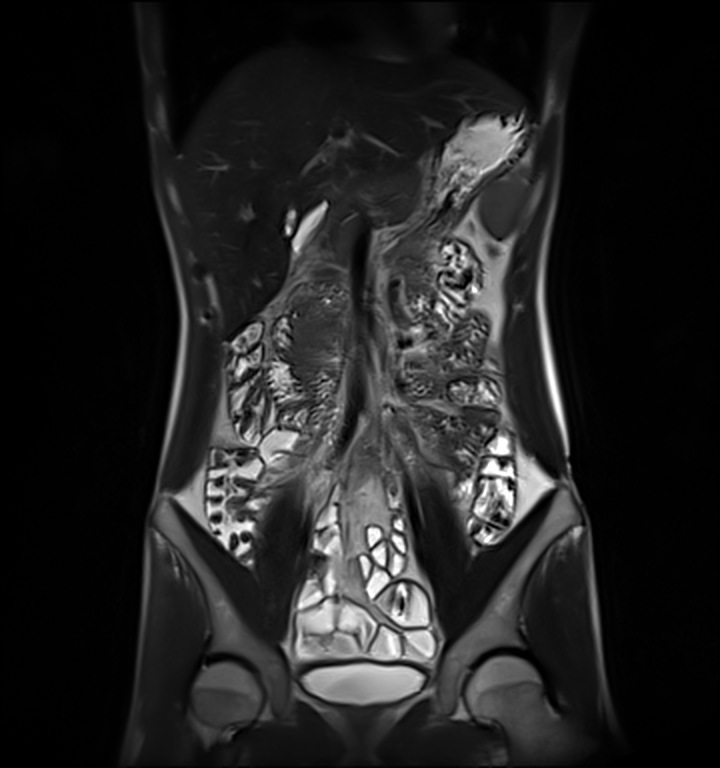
Magnetic resonance enterography at 3 T, coronal T2 HASTE.
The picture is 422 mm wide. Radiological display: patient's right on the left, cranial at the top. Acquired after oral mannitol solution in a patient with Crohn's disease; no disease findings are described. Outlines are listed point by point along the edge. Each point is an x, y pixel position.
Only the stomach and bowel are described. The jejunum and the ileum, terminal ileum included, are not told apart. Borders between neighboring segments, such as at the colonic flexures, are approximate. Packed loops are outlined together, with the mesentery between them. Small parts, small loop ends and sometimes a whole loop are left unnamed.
This slice shows the stomach, the duodenum, the small intestine on both sides, the cecum on the right side, the ascending colon on the right side, the transverse colon on both sides, the descending colon on the left side and the sigmoid colon.
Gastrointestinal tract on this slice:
- Stomach: outline (382, 230) (401, 232) (401, 239) (391, 251) (374, 255) (372, 242); outline (484, 98) (525, 102) (539, 110) (529, 147) (507, 171) (488, 177) (479, 186) (475, 199) (459, 219) (451, 223) (434, 221) (428, 211) (434, 152) (464, 111) (464, 104)
- Duodenum: outline (320, 198) (329, 200) (329, 213) (315, 239) (299, 255) (294, 255) (288, 245) (292, 226) (296, 218)
- Small intestine: outline (264, 486) (271, 488) (271, 501) (254, 519) (238, 504) (243, 502) (254, 488) (257, 490); outline (320, 282) (331, 282) (347, 290) (349, 301) (339, 311) (310, 315) (299, 324) (295, 365) (304, 374) (325, 368) (337, 378) (333, 396) (337, 415) (329, 431) (302, 441) (281, 469) (270, 469) (258, 453) (278, 417) (262, 373) (264, 346) (274, 320) (290, 311) (290, 292) (298, 286); outline (332, 494) (339, 502) (343, 542) (341, 551) (329, 558) (329, 567) (337, 578) (337, 591) (365, 606) (380, 624) (398, 632) (431, 634) (435, 640) (435, 653) (429, 661) (296, 657) (292, 647) (294, 604) (302, 582) (314, 567) (314, 558) (310, 555) (312, 522); outline (392, 476) (401, 482) (403, 488) (407, 565) (372, 601) (362, 589) (354, 558) (366, 551) (366, 526) (375, 524) (383, 528) (386, 536) (390, 533) (392, 510) (386, 503) (386, 482); outline (470, 310) (485, 312) (491, 320) (487, 349) (501, 368) (501, 423) (513, 437) (500, 429) (487, 440) (487, 453) (479, 462) (473, 482) (473, 499) (456, 499) (446, 472) (438, 465) (424, 435) (424, 408) (446, 414) (453, 414) (456, 408) (443, 399) (430, 399) (423, 405) (408, 403) (396, 389) (396, 376) (404, 364) (411, 362) (424, 374) (437, 378) (440, 368) (436, 348); outline (420, 264) (433, 264) (433, 329) (412, 325) (400, 311) (404, 282)
- Cecum: outline (230, 494) (239, 500) (237, 505) (255, 520) (251, 549) (239, 557) (226, 551) (214, 539) (204, 515) (204, 512) (213, 512) (221, 506)
- Ascending colon: outline (216, 444) (255, 450) (263, 460) (263, 473) (243, 501) (230, 493) (213, 511) (204, 511) (206, 460) (208, 450)
- Transverse colon: outline (254, 318) (263, 320) (261, 373) (277, 417) (259, 447) (246, 449) (238, 441) (240, 434) (226, 407) (230, 392) (224, 364) (228, 354) (222, 342); outline (456, 236) (481, 258) (483, 287) (469, 302) (463, 317) (448, 319) (436, 311) (436, 276) (448, 261) (440, 250)
- Descending colon: outline (500, 430) (509, 432) (513, 438) (515, 473) (521, 488) (515, 519) (505, 529) (498, 529) (495, 523) (474, 515) (472, 511) (472, 502) (478, 493) (474, 482) (480, 462) (488, 453) (486, 444)
- Sigmoid colon: outline (400, 578) (415, 580) (429, 594) (431, 627) (404, 631) (388, 621) (374, 605) (374, 598); outline (472, 516) (479, 516) (495, 524) (499, 530) (497, 537) (491, 541) (474, 539) (472, 530) (466, 525) (468, 518)